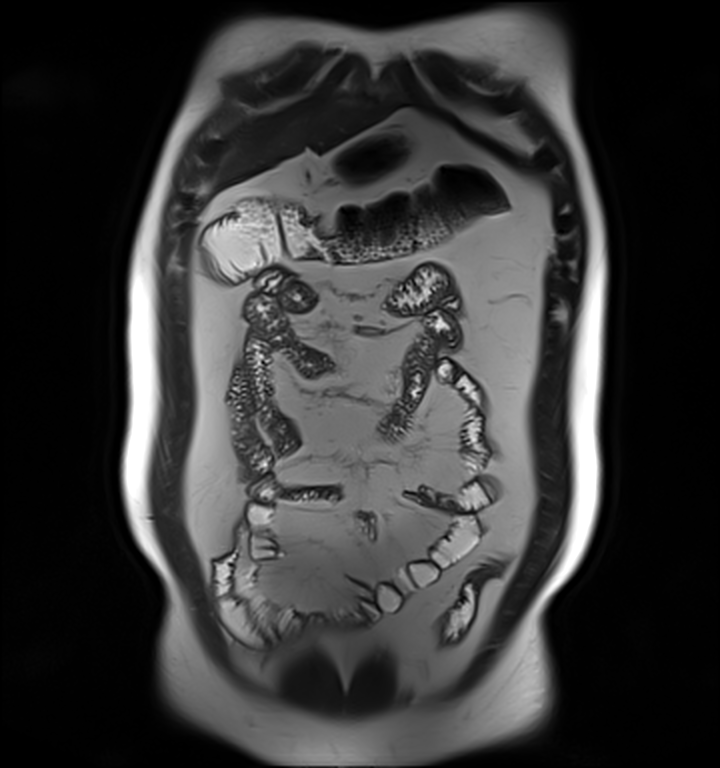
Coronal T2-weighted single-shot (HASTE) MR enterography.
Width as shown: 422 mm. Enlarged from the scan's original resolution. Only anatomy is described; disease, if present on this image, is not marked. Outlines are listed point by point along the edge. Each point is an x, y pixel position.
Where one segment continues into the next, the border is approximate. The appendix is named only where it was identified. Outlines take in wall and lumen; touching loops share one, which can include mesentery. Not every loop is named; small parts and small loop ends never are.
The stomach is seen at outline 380,132 395,132 407,138 409,155 403,165 365,185 344,181 334,169 334,158 356,140.
The small intestine is seen at outline 268,262 289,268 317,292 317,305 309,313 290,313 289,325 304,344 329,354 337,364 335,373 310,381 283,355 275,354 271,364 273,401 297,424 303,438 297,453 275,462 275,473 286,484 341,484 345,495 337,503 277,502 269,527 283,553 259,564 255,580 259,593 300,612 335,614 349,606 356,594 365,596 376,582 393,578 406,562 423,558 428,546 452,521 449,515 406,501 400,494 404,488 420,484 436,492 455,494 470,477 458,453 458,430 466,417 466,402 449,385 432,379 407,431 399,439 386,441 376,431 378,420 400,395 404,354 424,331 417,317 392,315 380,311 380,306 386,294 422,262 445,266 463,298 465,315 461,327 465,339 457,359 485,388 489,398 485,431 497,453 485,471 499,480 501,495 479,512 479,519 487,528 479,545 446,569 433,585 414,591 397,613 388,613 369,627 308,627 297,637 250,647 232,637 218,617 210,587 210,560 230,547 232,528 246,501 244,486 236,477 238,462 230,445 224,394 246,333 242,302 252,291 250,276, excluding the area inside outline 242,540 245,544 245,555 240,553 240,542.
The transverse colon is seen at outline 446,162 469,162 489,170 503,186 509,209 480,215 456,229 445,241 389,261 334,265 325,261 294,261 280,255 239,285 224,285 204,271 198,247 204,226 231,212 246,198 263,200 276,210 284,204 297,204 310,216 331,218 342,204 365,206 390,192 413,192 427,184 434,170.
The sigmoid colon is seen at outline 504,554 513,554 515,559 501,577 490,579 483,586 477,619 467,637 455,647 440,647 436,620 454,603 466,574 478,564.